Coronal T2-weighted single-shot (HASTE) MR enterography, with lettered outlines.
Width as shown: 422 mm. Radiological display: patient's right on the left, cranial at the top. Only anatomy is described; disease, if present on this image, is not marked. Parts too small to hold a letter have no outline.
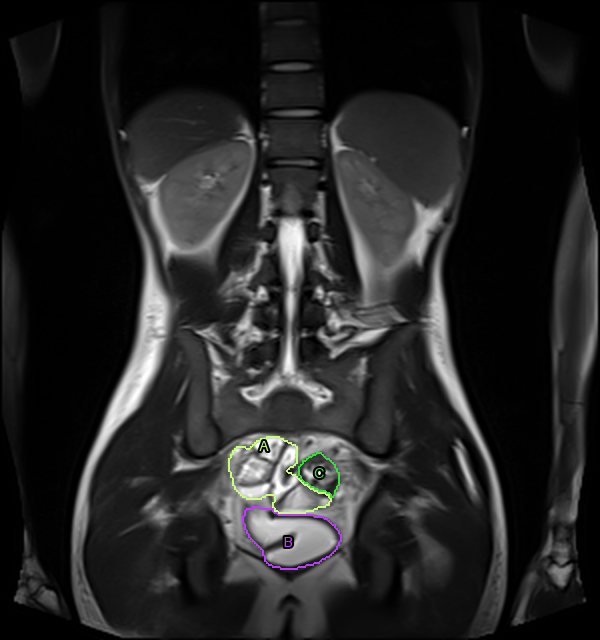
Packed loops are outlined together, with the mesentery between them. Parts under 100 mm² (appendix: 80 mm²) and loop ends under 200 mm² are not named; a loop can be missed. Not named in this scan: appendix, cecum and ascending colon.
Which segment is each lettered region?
A: small intestine (jejunum and ileum)
B: rectum
C: sigmoid colon